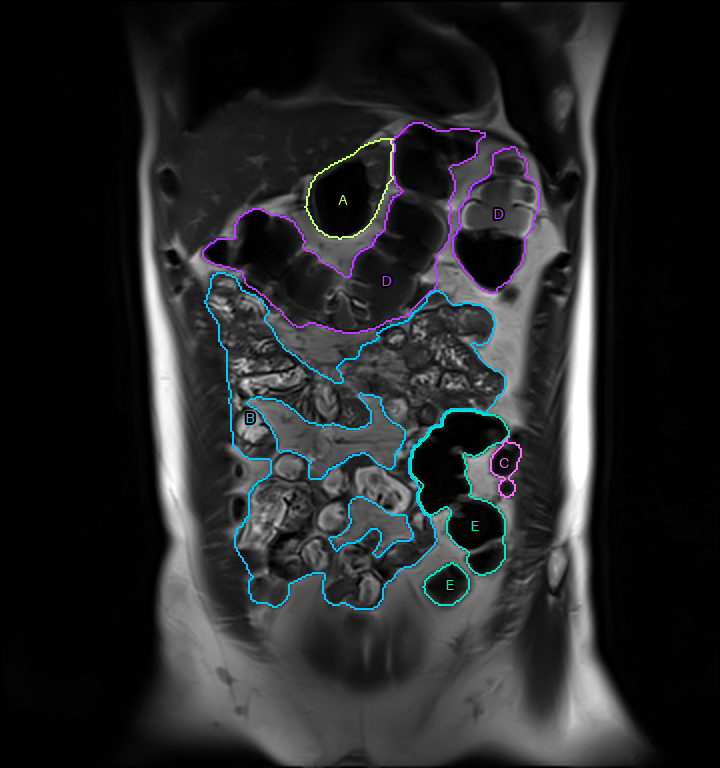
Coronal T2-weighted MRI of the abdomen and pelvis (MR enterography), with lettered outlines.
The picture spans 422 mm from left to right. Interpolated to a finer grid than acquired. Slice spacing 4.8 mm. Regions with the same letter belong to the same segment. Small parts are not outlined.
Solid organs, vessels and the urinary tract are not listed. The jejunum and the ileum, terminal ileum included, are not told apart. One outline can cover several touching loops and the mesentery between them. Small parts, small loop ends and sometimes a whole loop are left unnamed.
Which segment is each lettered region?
A: stomach
B: jejunum/ileum
C: descending colon
D: transverse colon
E: sigmoid colon